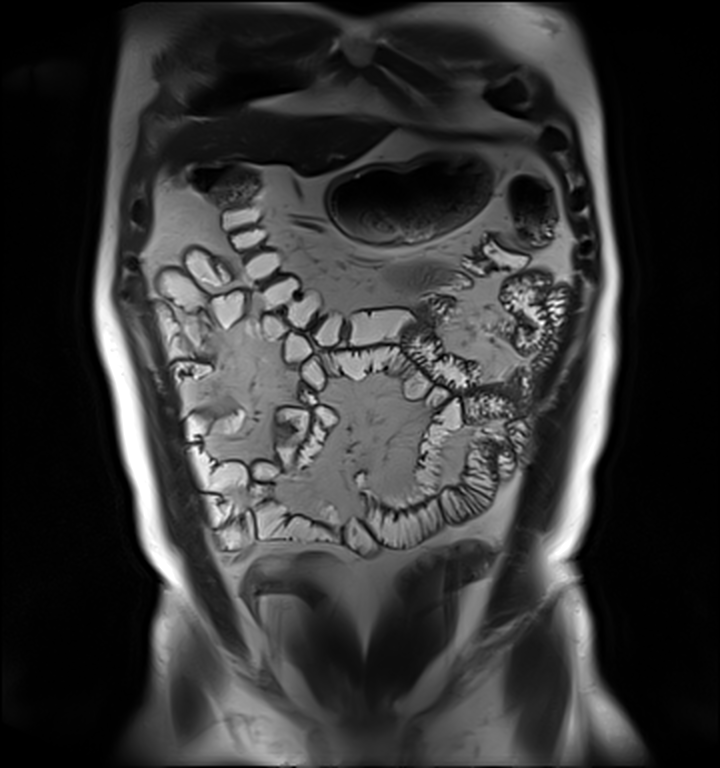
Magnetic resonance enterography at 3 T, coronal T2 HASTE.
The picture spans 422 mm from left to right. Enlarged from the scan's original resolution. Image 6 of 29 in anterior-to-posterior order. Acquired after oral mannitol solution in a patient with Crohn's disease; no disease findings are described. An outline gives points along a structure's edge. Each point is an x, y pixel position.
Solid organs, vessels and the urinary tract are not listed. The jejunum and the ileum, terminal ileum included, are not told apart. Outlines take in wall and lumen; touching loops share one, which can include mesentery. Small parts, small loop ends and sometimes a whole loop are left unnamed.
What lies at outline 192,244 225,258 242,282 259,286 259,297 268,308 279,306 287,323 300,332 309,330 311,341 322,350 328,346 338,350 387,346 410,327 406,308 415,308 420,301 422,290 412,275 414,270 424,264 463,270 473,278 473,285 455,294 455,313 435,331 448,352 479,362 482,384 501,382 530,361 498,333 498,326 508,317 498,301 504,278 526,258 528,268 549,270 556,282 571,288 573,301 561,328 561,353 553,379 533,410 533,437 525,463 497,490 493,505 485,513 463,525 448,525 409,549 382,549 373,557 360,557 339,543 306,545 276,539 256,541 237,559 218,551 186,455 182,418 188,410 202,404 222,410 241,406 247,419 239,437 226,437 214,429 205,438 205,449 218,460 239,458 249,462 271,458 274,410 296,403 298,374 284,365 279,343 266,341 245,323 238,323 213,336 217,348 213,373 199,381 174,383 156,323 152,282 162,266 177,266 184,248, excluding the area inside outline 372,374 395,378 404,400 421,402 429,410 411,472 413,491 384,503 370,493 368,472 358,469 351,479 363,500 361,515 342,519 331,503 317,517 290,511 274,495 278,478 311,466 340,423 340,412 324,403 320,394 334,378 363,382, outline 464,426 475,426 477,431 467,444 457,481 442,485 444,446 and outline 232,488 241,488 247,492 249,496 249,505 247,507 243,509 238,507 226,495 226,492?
Small bowel.
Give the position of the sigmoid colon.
Outline 310,550 327,550 341,562 321,582 329,590 329,599 325,603 306,603 287,595 264,595 259,600 261,619 254,623 242,593 250,562 260,556 299,556; outline 464,538 489,542 499,548 499,555 487,577 459,590 453,609 438,605 424,611 398,593 396,580 402,570 420,556.
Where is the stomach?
Outline 430,150 471,152 491,166 491,199 467,223 421,243 378,247 348,239 328,219 324,190 332,178 370,162 403,164.
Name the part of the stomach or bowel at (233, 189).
Transverse colon.
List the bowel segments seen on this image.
This slice shows the stomach, the small bowel on both sides of the midline, the transverse colon on both sides of the midline and the sigmoid colon on both sides of the midline.